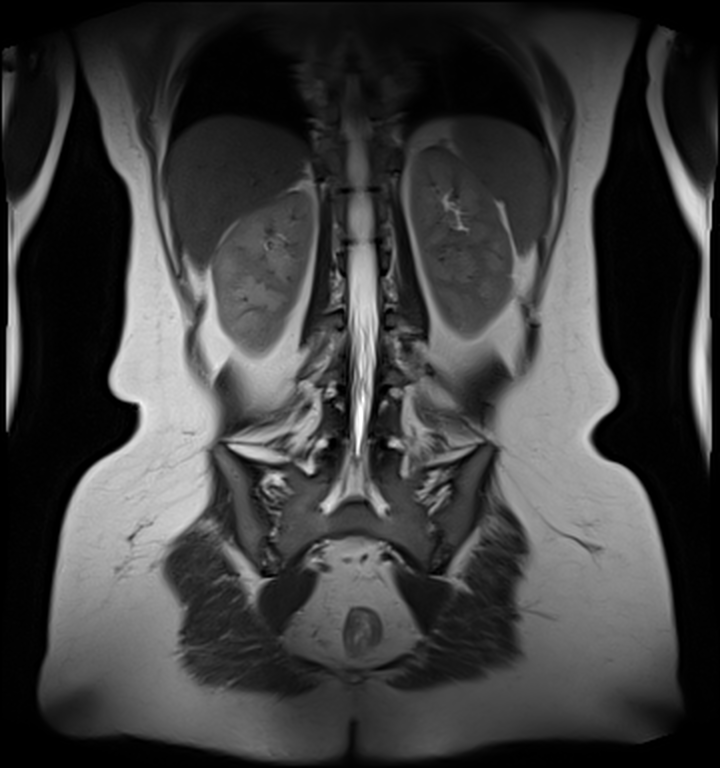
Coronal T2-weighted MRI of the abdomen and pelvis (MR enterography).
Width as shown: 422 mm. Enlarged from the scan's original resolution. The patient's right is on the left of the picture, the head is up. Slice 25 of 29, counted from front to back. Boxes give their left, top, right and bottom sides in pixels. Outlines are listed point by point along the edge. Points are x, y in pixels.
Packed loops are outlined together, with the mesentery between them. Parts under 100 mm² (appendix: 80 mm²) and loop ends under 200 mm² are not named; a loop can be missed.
The slice passes through the rectum.
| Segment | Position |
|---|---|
| rectum | box left=342, top=606, right=381, bottom=657 |